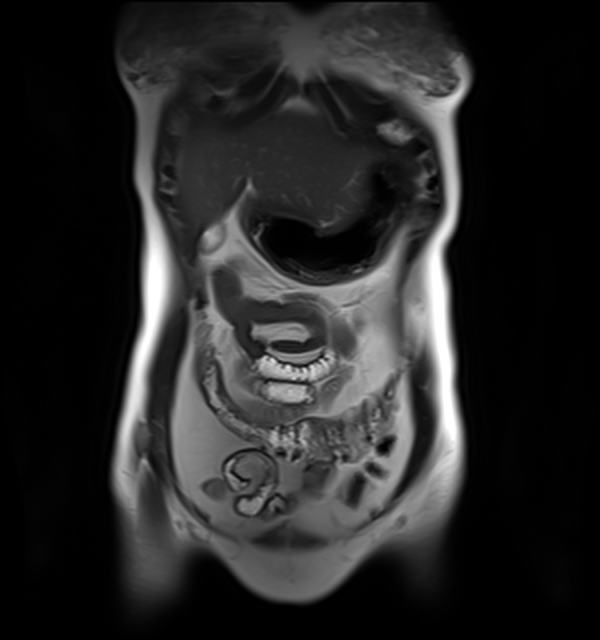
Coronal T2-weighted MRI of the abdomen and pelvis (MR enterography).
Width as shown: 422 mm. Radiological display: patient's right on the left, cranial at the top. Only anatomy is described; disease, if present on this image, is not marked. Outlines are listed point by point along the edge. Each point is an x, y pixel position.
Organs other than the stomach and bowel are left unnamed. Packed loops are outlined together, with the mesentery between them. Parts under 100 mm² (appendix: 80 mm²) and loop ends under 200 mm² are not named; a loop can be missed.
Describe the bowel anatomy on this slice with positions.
Seen on this image: the stomach on both sides of the midline, the small intestine on both sides of the midline, the transverse colon on both sides of the midline and the sigmoid colon on the patient's left.
The stomach is seen at outline 388,152 405,152 415,160 417,193 387,255 361,277 331,285 300,283 278,273 248,241 240,225 240,210 246,204 270,214 299,216 318,228 337,226 348,188 372,160.
The small intestine lies in 3 separate regions: outline 246,448 261,448 277,462 275,491 293,494 297,498 297,505 291,511 271,519 244,517 234,511 236,496 251,494 260,485 261,471 256,471 249,485 241,491 228,489 217,499 202,491 202,482 222,477 222,462 230,454; outline 220,268 229,270 237,278 242,298 281,300 286,294 311,294 327,302 353,336 355,347 351,355 339,356 339,365 347,370 347,375 339,391 330,395 315,413 296,417 281,427 260,425 236,413 232,400 243,406 252,400 261,402 262,398 248,391 236,375 242,348 234,339 232,324 218,309 212,274, excluding the area inside outline 286,322 295,322 305,326 309,335 301,341 299,339 266,341 254,335 256,324 265,326 266,324 285,324 and outline 268,350 275,350 282,354 303,354 312,350 319,350 319,353 307,363 294,363 293,361 284,361; outline 326,460 337,460 339,463 335,464 335,469 321,493 308,495 302,489 304,470.
The transverse colon lies at outline 200,322 211,328 207,343 215,350 215,357 223,374 223,385 231,398 235,413 254,424 281,428 308,416 331,420 350,406 359,408 364,402 375,402 372,394 381,394 387,390 392,380 397,382 397,389 391,399 399,409 389,418 385,433 377,441 372,441 367,451 353,461 326,459 304,469 303,461 292,463 274,459 260,447 259,441 246,441 222,425 206,405 194,379 194,356 198,347.
The sigmoid colon occupies outline 356,472 361,472 367,478 367,485 359,505 350,507 344,503 342,494.